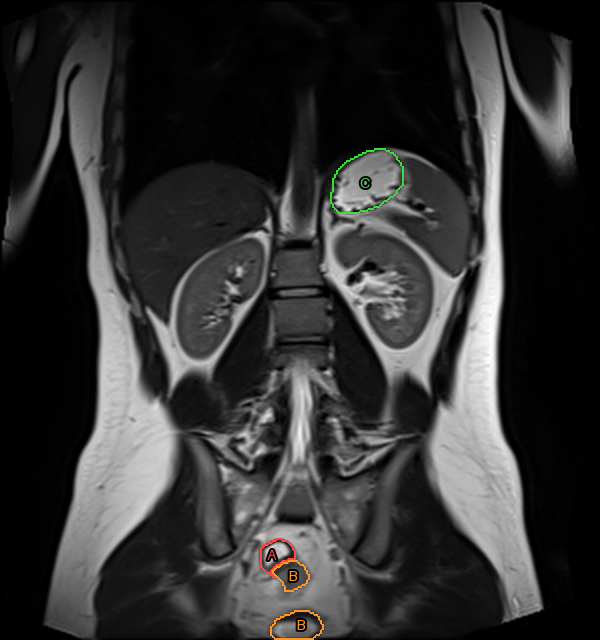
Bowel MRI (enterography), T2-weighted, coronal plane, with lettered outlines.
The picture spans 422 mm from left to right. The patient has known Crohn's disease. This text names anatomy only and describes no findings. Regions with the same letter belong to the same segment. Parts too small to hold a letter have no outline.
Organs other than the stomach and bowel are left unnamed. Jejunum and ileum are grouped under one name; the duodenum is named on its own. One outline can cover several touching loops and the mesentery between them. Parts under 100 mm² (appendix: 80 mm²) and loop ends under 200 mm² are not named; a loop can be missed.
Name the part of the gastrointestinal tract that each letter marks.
A: sigmoid colon
B: rectum
C: stomach